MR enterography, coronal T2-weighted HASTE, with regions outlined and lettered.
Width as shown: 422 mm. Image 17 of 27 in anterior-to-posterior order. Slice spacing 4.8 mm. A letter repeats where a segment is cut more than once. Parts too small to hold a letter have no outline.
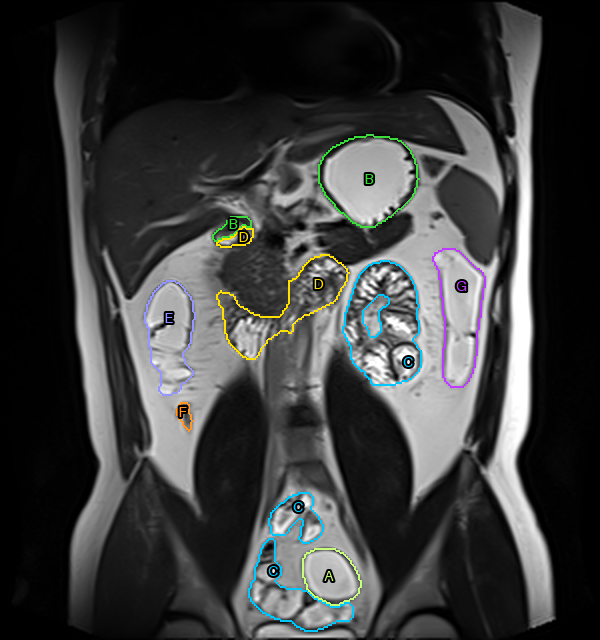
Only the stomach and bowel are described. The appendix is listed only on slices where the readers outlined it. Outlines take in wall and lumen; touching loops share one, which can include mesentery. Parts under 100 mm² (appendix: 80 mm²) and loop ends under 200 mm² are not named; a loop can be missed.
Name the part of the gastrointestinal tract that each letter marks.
A: sigmoid colon
B: stomach
C: small intestine (jejunum and ileum)
D: duodenum
E: ascending colon
F: appendix
G: descending colon